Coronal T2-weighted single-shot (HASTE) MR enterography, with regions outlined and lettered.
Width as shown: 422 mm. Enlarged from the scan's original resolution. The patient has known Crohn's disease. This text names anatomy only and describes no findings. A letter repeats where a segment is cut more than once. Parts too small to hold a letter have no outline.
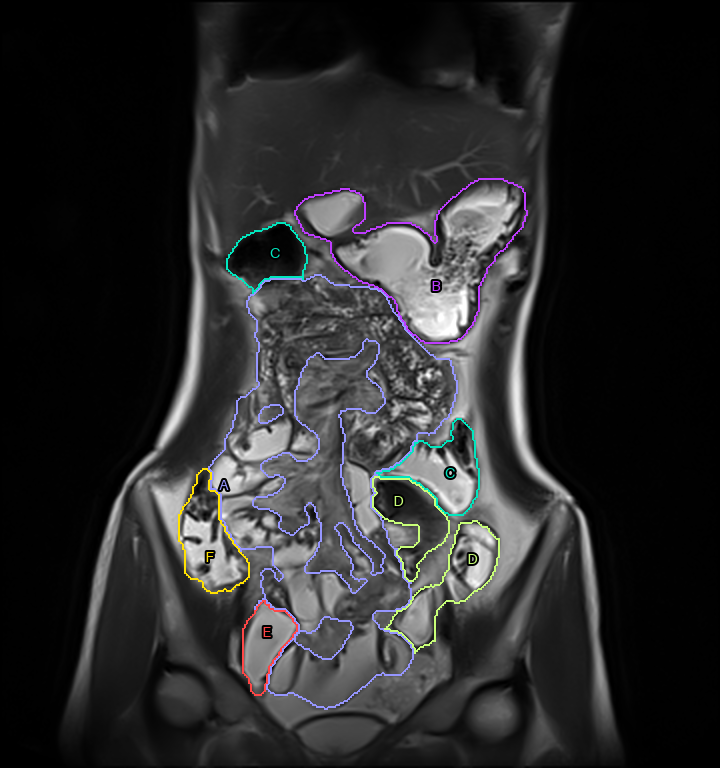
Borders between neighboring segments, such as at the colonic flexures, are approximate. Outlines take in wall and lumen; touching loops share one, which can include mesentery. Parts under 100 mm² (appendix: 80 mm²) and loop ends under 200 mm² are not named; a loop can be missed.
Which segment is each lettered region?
A: small intestine
B: stomach
C: transverse colon
D: sigmoid colon
E: cecum
F: ascending colon